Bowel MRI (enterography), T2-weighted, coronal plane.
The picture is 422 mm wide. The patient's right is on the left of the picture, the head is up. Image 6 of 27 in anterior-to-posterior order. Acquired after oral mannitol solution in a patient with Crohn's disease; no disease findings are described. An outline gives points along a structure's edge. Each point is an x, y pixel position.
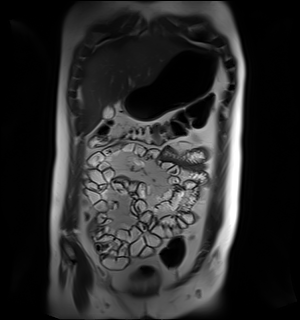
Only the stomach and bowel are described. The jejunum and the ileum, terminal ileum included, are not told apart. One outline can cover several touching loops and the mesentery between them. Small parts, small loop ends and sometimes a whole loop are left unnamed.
The slice passes through the stomach, the small intestine on both sides of the midline, the transverse colon on both sides of the midline and the sigmoid colon.
The stomach occupies outline 193,47 203,47 212,50 217,54 218,66 211,88 202,96 181,107 169,111 154,120 142,121 131,117 122,105 125,96 134,88 150,82 175,54 186,48.
The small intestine is seen at outline 119,141 136,142 148,149 156,148 160,150 169,145 179,154 193,148 201,146 205,147 209,152 209,158 205,162 205,170 209,176 209,184 201,188 199,198 190,209 198,216 194,223 183,229 178,235 163,239 162,243 155,249 155,252 152,255 144,258 131,257 130,262 125,268 121,270 110,270 101,264 99,256 94,249 93,241 87,233 88,224 96,215 97,211 83,193 83,176 87,167 86,160 91,154, not counting the area inside outline 121,152 132,153 140,158 142,163 147,160 154,160 155,163 168,174 166,181 170,185 170,187 161,195 156,197 156,203 152,209 148,208 148,204 145,199 149,193 147,184 141,180 132,180 123,174 116,175 115,170 107,160 108,157, outline 110,188 122,195 127,194 130,197 131,199 129,204 129,212 135,221 130,226 120,227 117,229 111,227 113,219 108,216 107,212 109,210 117,209 119,203 116,200 107,199 107,194 and outline 158,211 170,211 174,212 174,213 173,214 169,213 160,217 158,217 156,215 156,213.
The transverse colon lies at outline 209,93 215,94 215,102 207,123 201,128 190,129 188,134 185,136 177,137 161,146 151,145 136,140 122,140 118,138 100,147 89,147 87,144 88,139 93,134 94,131 107,119 112,120 114,123 113,126 110,128 109,133 114,138 118,138 126,133 131,127 143,127 157,122 162,123 168,120 176,112 184,109.
The sigmoid colon appears in 2 parts: outline 142,265 148,265 153,267 155,269 155,273 147,279 132,279 131,275; outline 180,235 183,236 185,240 185,255 177,267 167,268 161,261 159,253 167,245 171,238.